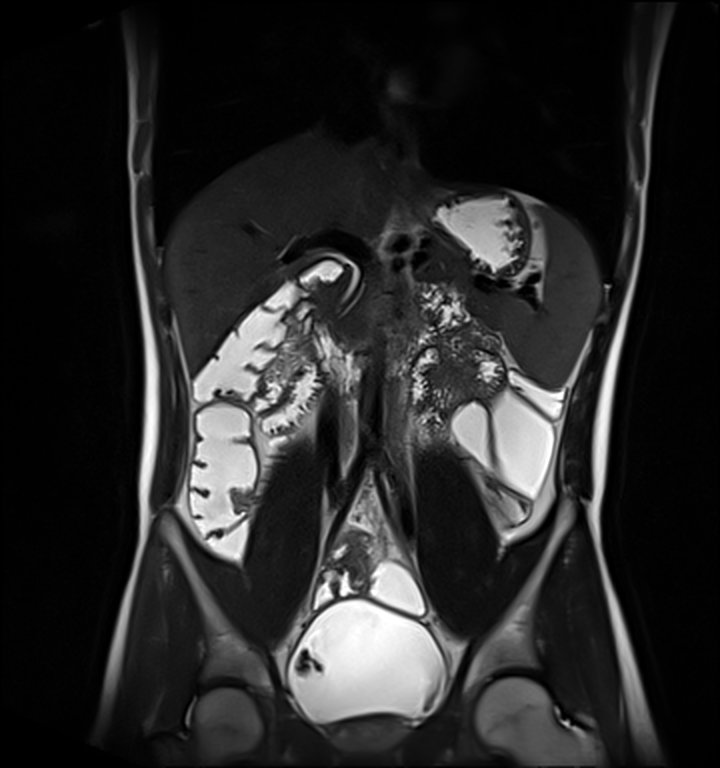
Magnetic resonance enterography at 3 T, coronal T2 HASTE.
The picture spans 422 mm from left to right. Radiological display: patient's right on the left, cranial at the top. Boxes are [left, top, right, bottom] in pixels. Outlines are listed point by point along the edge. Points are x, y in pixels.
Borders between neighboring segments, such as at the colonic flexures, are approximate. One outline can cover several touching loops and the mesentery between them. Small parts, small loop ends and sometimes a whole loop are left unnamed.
Stomach and bowel:
- Stomach: box [430, 188, 533, 277]
- Duodenum: outline 324,256 345,262 349,271 317,294 317,317 329,326 338,340 367,358 361,383 349,397 338,395 322,375 306,344 292,337 286,329 288,312 296,301 296,276; outline 420,282 437,282 445,292 437,308 435,333 399,379 388,379 388,348 406,345 410,296
- Small intestine: outline 284,344 305,352 323,389 289,443 275,455 268,455 250,404 262,389 266,368; box [310, 524, 371, 611]; outline 442,284 457,288 465,296 467,307 501,332 503,359 511,369 485,405 472,399 467,405 462,403 450,409 447,433 424,439 408,405 408,376 422,348 434,339 438,308 446,297
- Cecum: box [186, 490, 249, 563]
- Ascending colon: outline 284,282 291,282 295,288 285,318 285,339 263,370 259,391 249,404 261,462 257,487 251,495 198,489 190,491 186,499 194,443 190,380 226,332
- Descending colon: outline 492,478 501,480 533,508 525,523 518,523 515,527 504,523 494,497; outline 510,370 517,370 535,380 546,392 567,390 565,407 557,420 559,431 556,422 537,405 504,383
- Sigmoid colon: box [366, 558, 429, 619]; outline 502,384 511,386 537,406 555,422 559,432 559,443 553,450 551,467 535,507 501,479 488,475 476,465 468,448 461,443 454,445 448,435 450,410 462,404 467,406 472,400 487,408 486,400